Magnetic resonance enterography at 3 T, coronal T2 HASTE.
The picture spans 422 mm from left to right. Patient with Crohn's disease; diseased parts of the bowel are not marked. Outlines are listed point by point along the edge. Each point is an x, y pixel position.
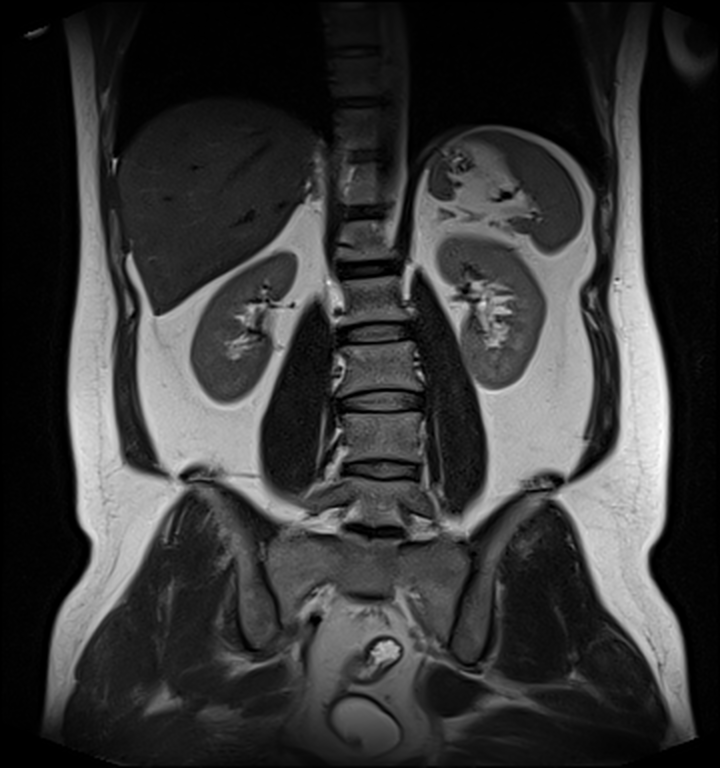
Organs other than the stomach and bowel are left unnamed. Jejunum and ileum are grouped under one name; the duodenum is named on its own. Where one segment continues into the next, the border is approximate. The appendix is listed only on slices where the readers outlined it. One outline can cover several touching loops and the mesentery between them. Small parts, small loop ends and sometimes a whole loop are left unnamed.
This slice shows the stomach on the left side and the rectum.
Stomach: outline 444,144 461,144 469,152 473,165 467,171 456,173 438,163 436,152.
The rectum appears in 2 parts: outline 344,690 375,698 399,720 403,741 393,751 364,759 354,755 330,731 326,710; outline 378,636 395,638 403,646 401,659 375,683 358,685 348,681 344,675 346,662 361,654 368,642.